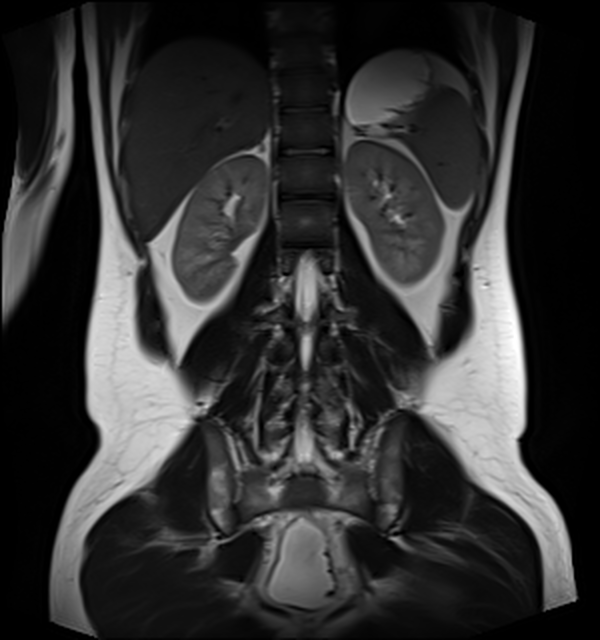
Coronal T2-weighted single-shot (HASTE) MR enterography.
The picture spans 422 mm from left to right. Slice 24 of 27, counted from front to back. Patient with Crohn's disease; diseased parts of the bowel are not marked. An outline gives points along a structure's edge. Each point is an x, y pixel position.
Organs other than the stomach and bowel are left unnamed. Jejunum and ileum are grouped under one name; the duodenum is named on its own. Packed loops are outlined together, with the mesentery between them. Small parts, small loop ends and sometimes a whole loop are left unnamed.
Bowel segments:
- Stomach: outline (392, 46) (411, 48) (421, 54) (433, 68) (435, 81) (425, 97) (405, 115) (394, 117) (379, 129) (356, 129) (348, 125) (342, 115) (344, 82) (360, 62)
- Rectum: outline (296, 514) (313, 520) (325, 532) (333, 560) (333, 605) (323, 611) (292, 609) (289, 605) (274, 603) (264, 593) (268, 574) (278, 561) (278, 532)